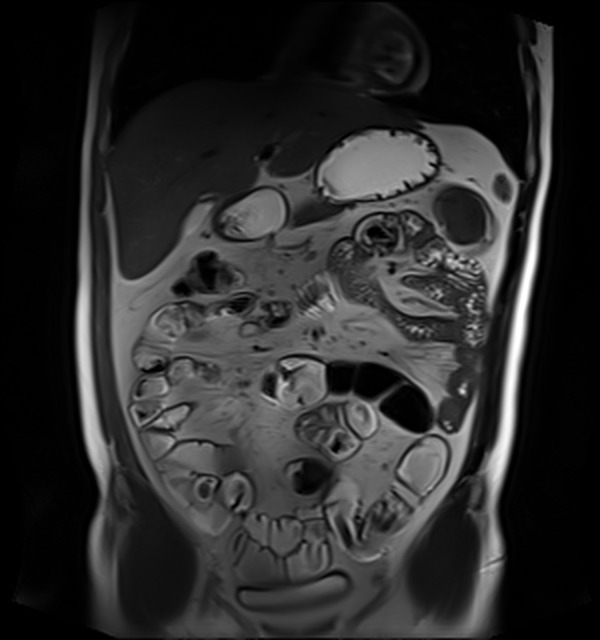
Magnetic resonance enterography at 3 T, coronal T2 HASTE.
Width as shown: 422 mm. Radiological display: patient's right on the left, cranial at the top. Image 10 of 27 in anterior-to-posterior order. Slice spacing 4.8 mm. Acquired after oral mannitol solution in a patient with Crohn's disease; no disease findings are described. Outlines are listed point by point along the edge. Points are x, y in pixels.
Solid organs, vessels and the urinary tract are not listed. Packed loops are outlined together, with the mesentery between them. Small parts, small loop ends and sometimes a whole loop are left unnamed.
The stomach lies in 2 separate regions: outline 258,186 273,186 285,194 289,202 285,227 257,241 222,239 212,227 216,210 224,202; outline 368,126 399,126 427,134 441,154 439,173 427,185 393,199 334,205 318,195 314,187 314,168 342,136.
The small bowel lies in 2 separate regions: outline 406,208 427,218 452,250 473,256 487,282 487,323 479,373 469,407 455,433 446,433 439,427 432,429 436,423 434,406 446,395 444,384 454,367 452,346 439,341 410,341 377,309 352,303 343,297 337,300 331,313 308,319 294,309 283,327 251,337 242,337 238,333 242,321 239,317 212,317 192,325 171,350 172,356 189,356 219,368 217,383 184,377 169,388 167,397 170,402 193,404 193,411 175,435 231,446 237,454 239,469 251,478 255,486 254,510 277,518 291,514 300,506 321,502 323,517 333,532 331,563 319,575 303,581 290,581 285,577 260,579 250,575 236,565 236,538 242,531 242,522 234,519 221,533 206,533 198,529 190,512 172,497 164,476 148,457 138,430 128,415 130,392 140,377 130,357 132,346 142,333 148,316 164,304 182,300 213,304 227,300 236,292 251,292 262,300 285,300 295,304 300,286 326,267 330,246 338,238 347,236 362,216 370,212 399,212, not counting the area inside outline 404,252 411,254 417,267 404,273 399,278 399,283 435,302 443,313 404,313 386,297 382,286 366,271 366,262 370,258 383,258; outline 334,398 369,404 375,415 381,418 377,433 371,437 360,435 359,451 343,461 334,461 323,451 302,441 294,431 300,414 313,412.
Transverse colon, 2 separate parts: outline 204,248 217,252 224,262 237,268 243,274 243,285 221,293 174,295 170,289 172,282 184,275 192,256; outline 446,180 469,182 471,189 453,219 447,225 442,225 436,219 432,206 438,190.
The descending colon occupies outline 472,186 485,198 493,214 493,241 485,249 458,245 446,231 446,226 470,195.
The sigmoid colon occupies outline 288,354 315,356 322,366 330,362 355,362 385,366 407,374 425,392 433,414 431,429 423,433 439,434 451,446 451,461 445,477 415,508 407,523 387,538 387,551 377,561 358,563 348,557 338,534 332,531 324,517 322,496 319,493 296,493 290,476 284,473 284,466 294,458 317,458 325,462 334,476 357,482 363,509 367,510 390,489 394,468 402,452 420,436 396,431 376,415 369,403 353,395 334,393 314,399 309,405 289,409 280,409 271,399 258,397 254,391 258,370.